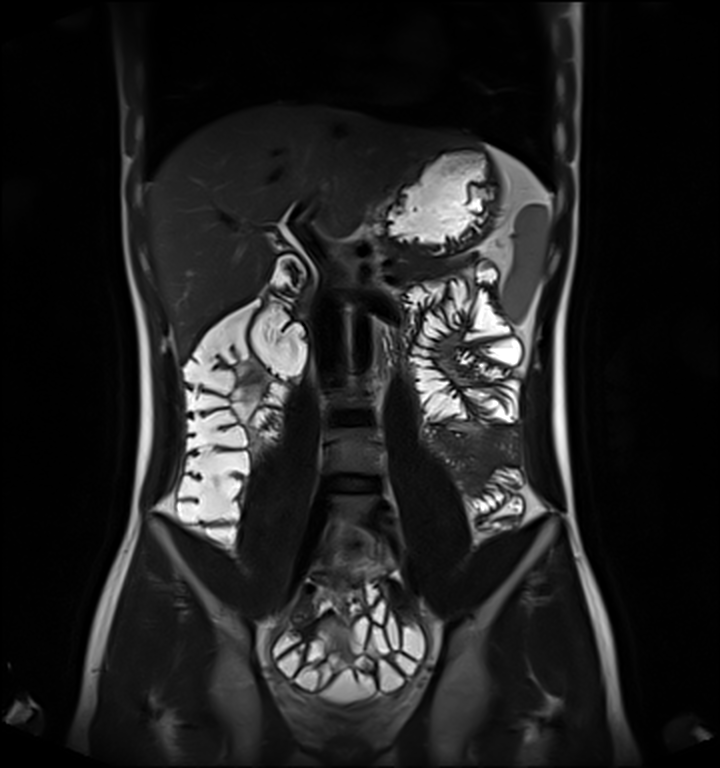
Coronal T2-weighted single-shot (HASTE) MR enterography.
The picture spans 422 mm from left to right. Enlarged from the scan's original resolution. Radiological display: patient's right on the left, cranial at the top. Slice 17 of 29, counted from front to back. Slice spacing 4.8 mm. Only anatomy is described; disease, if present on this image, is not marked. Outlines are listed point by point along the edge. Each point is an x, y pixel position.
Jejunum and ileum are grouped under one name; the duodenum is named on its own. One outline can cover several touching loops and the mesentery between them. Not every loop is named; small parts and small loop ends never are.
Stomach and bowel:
- Stomach: outline (470, 146) (483, 148) (493, 158) (499, 176) (499, 211) (489, 235) (467, 251) (453, 255) (436, 255) (423, 247) (398, 245) (388, 239) (382, 220) (386, 208) (396, 199) (398, 188) (413, 180) (420, 168) (440, 152)
- Duodenum: outline (288, 248) (303, 254) (311, 268) (309, 281) (293, 308) (293, 317) (307, 328) (311, 348) (309, 367) (297, 385) (278, 381) (250, 355) (250, 316) (268, 287) (272, 260); outline (410, 284) (417, 284) (425, 294) (423, 307) (417, 316) (417, 331) (407, 353) (378, 383) (374, 348) (388, 326) (402, 321) (400, 294)
- Small intestine (jejunum and ileum): outline (270, 382) (281, 384) (289, 395) (283, 406) (285, 423) (281, 437) (275, 443) (262, 443) (254, 437) (246, 422) (250, 414) (262, 405); outline (392, 568) (401, 572) (403, 581) (399, 595) (394, 595) (391, 603) (405, 608) (421, 624) (429, 644) (419, 671) (397, 693) (336, 705) (298, 689) (280, 675) (270, 659) (270, 646) (290, 625) (306, 582) (314, 588) (316, 582) (327, 588) (337, 611) (318, 619) (317, 629) (325, 632) (333, 647) (347, 658) (350, 624) (344, 613) (346, 594) (348, 590) (363, 588) (366, 580) (383, 576); outline (454, 276) (465, 278) (476, 292) (489, 290) (495, 307) (506, 322) (513, 324) (523, 342) (523, 363) (515, 370) (521, 378) (517, 429) (523, 485) (495, 509) (479, 515) (470, 507) (438, 448) (422, 433) (420, 406) (404, 359) (424, 307) (426, 294) (418, 284), excluding the area inside outline (454, 336) (457, 336) (457, 341) (451, 345) (446, 345) (446, 342), outline (442, 362) (447, 362) (449, 367) (454, 372) (457, 372) (457, 375) (460, 378) (465, 380) (465, 383) (463, 385) (456, 383) (452, 379) (452, 376) (442, 367) and outline (464, 424) (473, 424) (475, 426) (475, 431) (470, 431) (469, 429) (460, 427)
- Cecum: outline (194, 518) (239, 518) (239, 539) (231, 547) (222, 547) (200, 537) (184, 527)
- Ascending colon: outline (254, 302) (247, 328) (249, 357) (235, 366) (237, 383) (231, 392) (231, 405) (247, 428) (251, 452) (251, 473) (239, 498) (241, 513) (239, 517) (194, 517) (182, 523) (174, 511) (174, 490) (184, 459) (180, 366) (214, 318)
- Transverse colon: outline (254, 370) (265, 376) (263, 401) (249, 414) (247, 421) (242, 421) (232, 405) (232, 392) (236, 384) (239, 386)
- Descending colon: outline (480, 258) (491, 260) (499, 270) (493, 297) (489, 289) (478, 287) (474, 281) (474, 266)
- Sigmoid colon: outline (312, 572) (343, 572) (350, 578) (363, 578) (365, 585) (357, 589) (330, 589) (312, 581); outline (514, 496) (525, 500) (525, 513) (513, 527) (487, 533) (474, 527) (476, 516) (495, 512)
- Rectum: outline (336, 736) (351, 736) (361, 740) (365, 744) (365, 753) (353, 761) (334, 759) (326, 746)